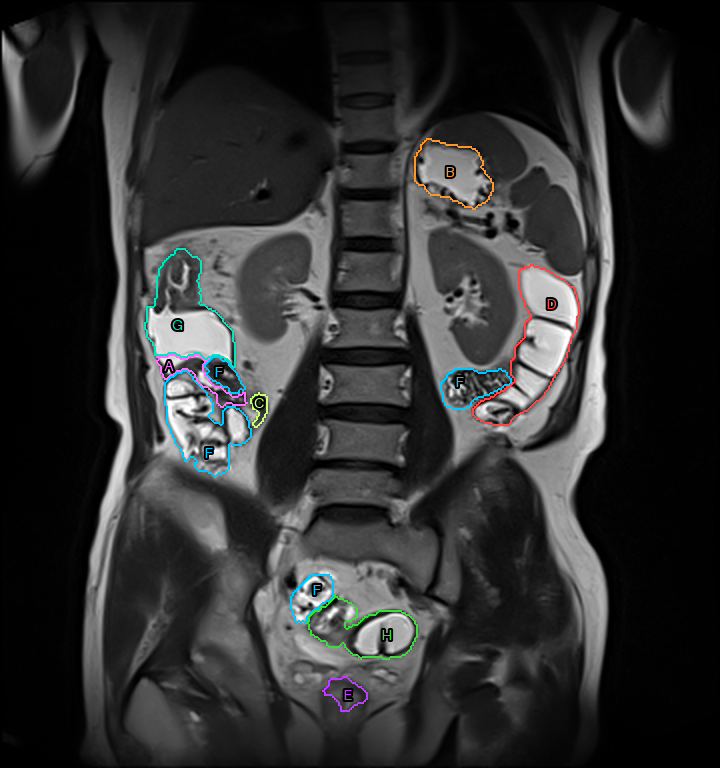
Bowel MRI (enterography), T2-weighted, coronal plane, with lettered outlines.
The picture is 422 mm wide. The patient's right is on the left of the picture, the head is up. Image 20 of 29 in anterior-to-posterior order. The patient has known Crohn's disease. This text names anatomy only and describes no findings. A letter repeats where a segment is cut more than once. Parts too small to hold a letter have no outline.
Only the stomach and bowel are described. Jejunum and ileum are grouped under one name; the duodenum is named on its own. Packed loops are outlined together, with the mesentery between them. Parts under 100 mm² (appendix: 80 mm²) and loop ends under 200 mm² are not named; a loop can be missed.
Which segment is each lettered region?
A: cecum
B: stomach
C: appendix
D: descending colon
E: rectum
F: jejunum/ileum
G: ascending colon
H: sigmoid colon